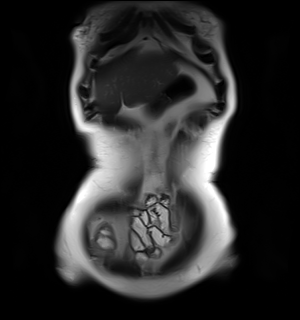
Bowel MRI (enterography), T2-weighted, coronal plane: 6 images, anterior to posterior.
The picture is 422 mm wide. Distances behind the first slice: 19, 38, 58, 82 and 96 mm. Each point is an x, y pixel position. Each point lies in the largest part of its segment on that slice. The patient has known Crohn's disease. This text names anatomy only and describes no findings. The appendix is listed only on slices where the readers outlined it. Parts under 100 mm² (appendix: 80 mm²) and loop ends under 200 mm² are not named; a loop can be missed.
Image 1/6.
Stomach (183, 86), small intestine (164, 211).
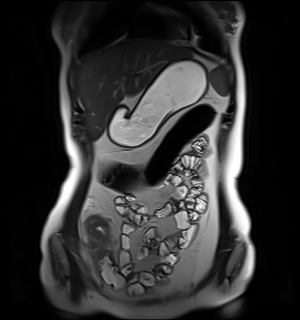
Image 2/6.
Stomach (180, 84), small intestine (200, 206), cecum (92, 244), ascending colon (97, 219), transverse colon (121, 178).
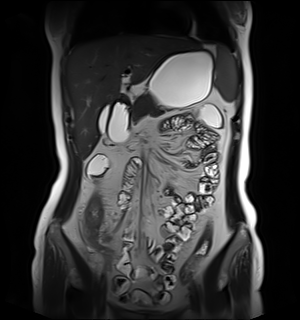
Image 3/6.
Stomach (182, 79), small intestine (202, 191), cecum (92, 231), ascending colon (94, 214), transverse colon (209, 114), descending colon (208, 233), sigmoid colon (185, 272).
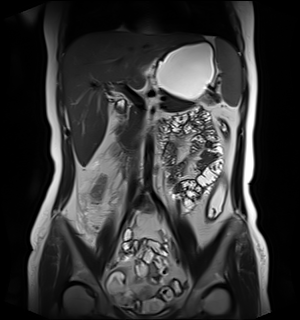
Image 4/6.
Stomach (186, 72), duodenum (122, 157), small intestine (219, 149), ascending colon (97, 193), descending colon (217, 199), sigmoid colon (175, 283).
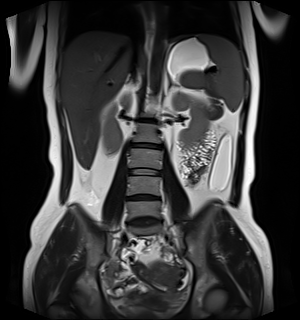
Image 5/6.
Stomach (189, 54), small intestine (141, 244), descending colon (221, 171), sigmoid colon (138, 267).
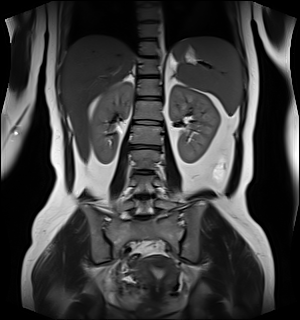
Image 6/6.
Stomach (189, 56), small intestine (111, 298), descending colon (219, 170), sigmoid colon (132, 260).
Course from stomach to rectum: stomach (images 1, 2, 3, 4, 5 and 6); duodenum (image 4); small intestine (images 1, 2, 3, 4, 5 and 6); cecum (images 2 and 3); ascending colon (images 2, 3 and 4); transverse colon (images 2 and 3); descending colon (images 3, 4, 5 and 6); sigmoid colon (images 3, 4, 5 and 6).